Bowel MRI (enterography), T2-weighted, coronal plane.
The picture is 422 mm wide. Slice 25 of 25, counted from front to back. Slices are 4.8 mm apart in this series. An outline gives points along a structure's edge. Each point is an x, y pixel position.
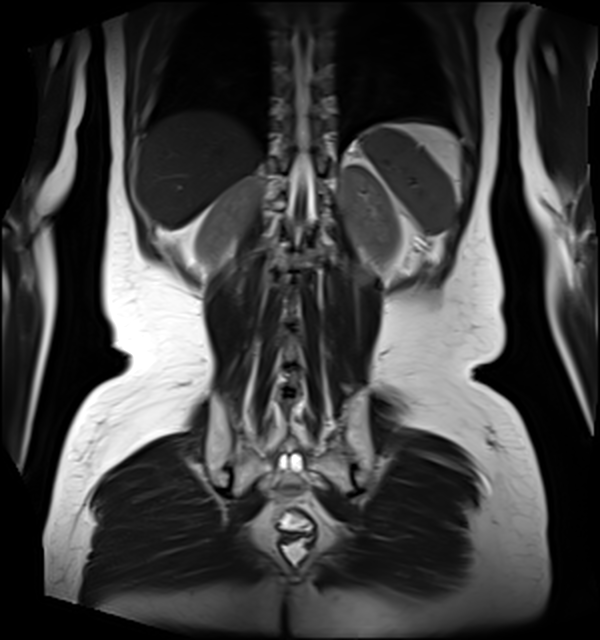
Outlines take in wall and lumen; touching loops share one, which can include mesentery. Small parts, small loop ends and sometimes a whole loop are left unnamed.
{"descending colon": "outline (414, 234) (423, 236) (431, 244) (423, 255) (416, 255) (412, 251) (410, 240)", "rectum": "outline (290, 506) (305, 510) (317, 522) (315, 545) (307, 559) (297, 567) (292, 567) (280, 555) (276, 545) (280, 532) (276, 531) (274, 520)"}